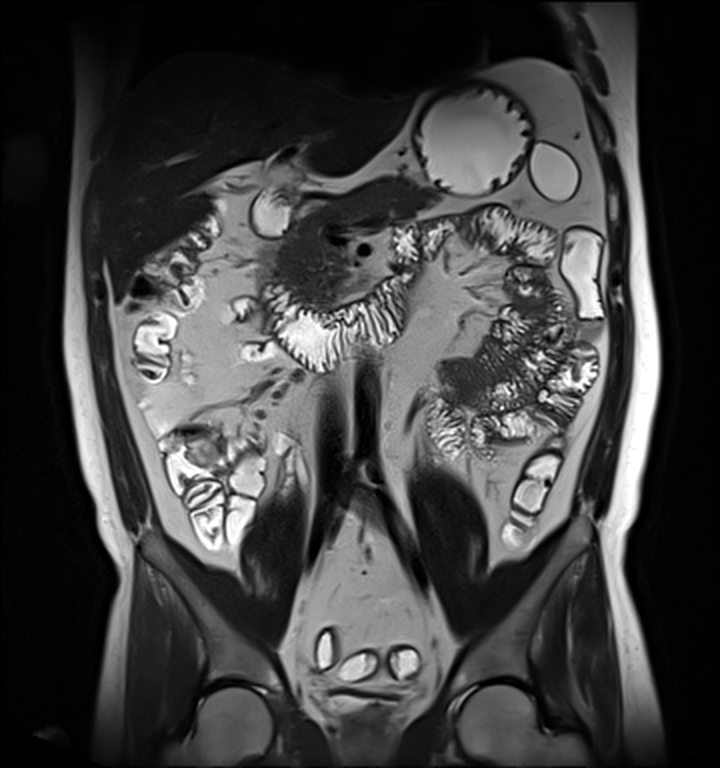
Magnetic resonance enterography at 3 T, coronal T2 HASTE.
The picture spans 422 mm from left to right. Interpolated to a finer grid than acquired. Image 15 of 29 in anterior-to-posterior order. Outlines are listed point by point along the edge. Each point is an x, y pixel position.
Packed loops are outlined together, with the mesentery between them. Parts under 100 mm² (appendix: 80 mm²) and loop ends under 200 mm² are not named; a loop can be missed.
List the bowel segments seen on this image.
Seen on this image: the stomach to the left of the midline, the duodenum on both sides of the midline, the jejunum/ileum on both sides of the midline, the cecum to the right of the midline, the ascending colon to the right of the midline, the transverse colon on both sides of the midline, the descending colon to the left of the midline and the sigmoid colon on both sides of the midline.
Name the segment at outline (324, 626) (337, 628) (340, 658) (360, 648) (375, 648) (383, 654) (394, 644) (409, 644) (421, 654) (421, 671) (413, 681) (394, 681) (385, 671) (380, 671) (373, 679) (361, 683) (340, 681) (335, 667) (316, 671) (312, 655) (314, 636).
Sigmoid colon.
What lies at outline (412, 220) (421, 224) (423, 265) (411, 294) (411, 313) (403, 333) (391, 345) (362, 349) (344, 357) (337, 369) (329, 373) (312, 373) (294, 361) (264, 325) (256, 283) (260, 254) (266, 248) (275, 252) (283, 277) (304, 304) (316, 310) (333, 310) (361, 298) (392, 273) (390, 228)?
Duodenum.
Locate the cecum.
Outline (178, 424) (173, 430) (178, 438) (201, 442) (206, 448) (231, 460) (231, 465) (213, 479) (190, 479) (187, 491) (181, 497) (176, 497) (168, 487) (162, 454) (158, 449) (158, 442).